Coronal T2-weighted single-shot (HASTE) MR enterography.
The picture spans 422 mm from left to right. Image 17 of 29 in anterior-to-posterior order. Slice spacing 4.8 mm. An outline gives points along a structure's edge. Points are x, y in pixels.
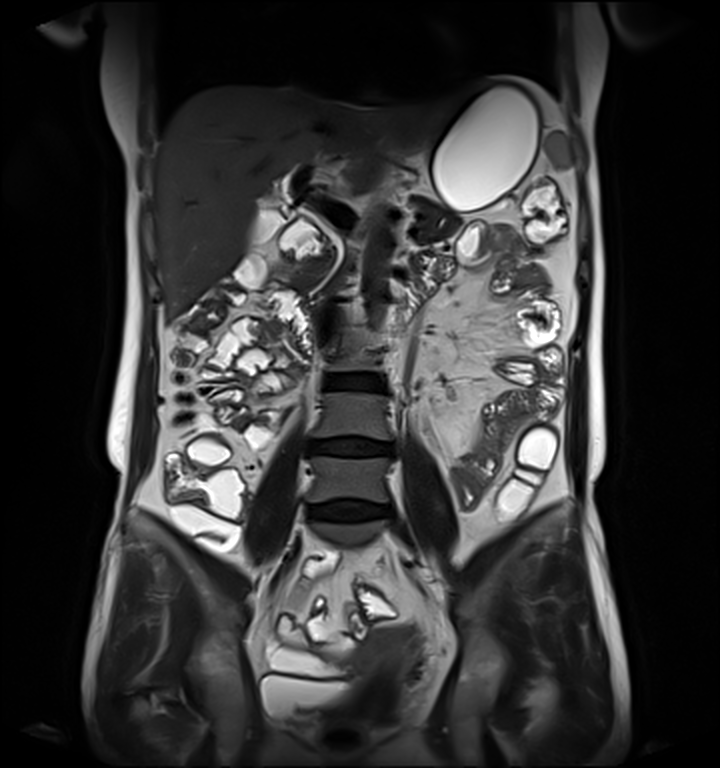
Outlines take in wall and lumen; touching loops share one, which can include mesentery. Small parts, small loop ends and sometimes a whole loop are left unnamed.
This slice shows the stomach on the patient's left, the duodenum on both sides of the midline, the small intestine on both sides of the midline, the cecum on the patient's right, the ascending colon on the patient's right, the transverse colon on the patient's left, the descending colon on the patient's left, the sigmoid colon and the rectum.
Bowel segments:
- Stomach: outline 500,80 523,84 541,106 543,131 537,159 509,197 483,211 454,213 442,203 430,183 428,154 462,106 474,94
- Duodenum: outline 296,214 313,218 327,236 327,245 317,257 290,265 287,272 287,281 311,298 315,344 311,359 288,349 284,341 286,326 258,303 258,292 266,287 270,272 284,257 276,249 276,234; outline 422,248 431,248 439,254 437,275 441,285 415,310 417,317 411,322 409,333 403,337 390,337 384,326 404,303 402,288 416,275 408,256
- Small intestine: outline 170,504 195,504 207,508 220,520 241,522 239,543 227,553 204,547 172,523; outline 242,314 267,316 279,326 287,349 309,366 293,389 261,403 249,402 254,410 269,406 283,412 277,435 263,451 252,451 244,438 229,427 202,421 208,415 208,404 196,393 198,362 208,355 228,324; outline 316,596 327,600 327,625 332,632 346,629 346,606 355,604 361,617 371,624 369,633 341,658 345,673 337,681 312,681 274,673 264,659 264,644 274,635 276,616 291,612 301,622; outline 326,552 335,552 339,556 337,567 323,577 300,585 304,560; outline 474,220 511,226 531,250 531,259 549,274 551,295 561,308 563,320 557,343 563,350 565,401 555,419 532,419 515,434 503,454 499,473 479,503 473,509 464,509 452,481 452,468 480,437 480,408 514,387 498,377 492,366 498,358 530,353 518,335 516,304 511,297 492,297 487,267 458,267 455,275 443,283 438,275 440,254 436,250 449,246
- Cecum: outline 230,468 237,468 247,484 243,509 237,521 226,521 212,515 206,507 205,497 203,505 194,501 208,476
- Ascending colon: outline 200,432 221,434 233,450 231,461 203,476 205,483 197,499 166,501 162,493 166,454 183,454 188,440; outline 254,252 265,254 269,262 265,287 257,293 246,291 243,303 229,306 225,321 209,332 211,341 207,349 195,352 195,365 176,365 170,352 180,345 178,336 182,326 202,300 216,297 216,286 240,285 232,275 232,268
- Transverse colon: outline 540,176 551,176 559,184 565,205 554,201 536,207 522,219 522,194 528,184
- Descending colon: outline 534,422 551,424 557,430 559,451 555,463 527,511 515,519 500,521 494,505 496,494 514,469 518,436; outline 554,202 565,206 569,220 567,235 541,247 526,243 522,229 524,218 536,208
- Sigmoid colon: outline 356,574 385,594 397,608 395,619 377,623 364,619 352,593 352,580
- Rectum: outline 396,660 405,666 397,721 362,729 365,747 359,753 326,751 326,710, minus the area inside outline 380,690 383,690 383,707 380,698 376,697 376,694